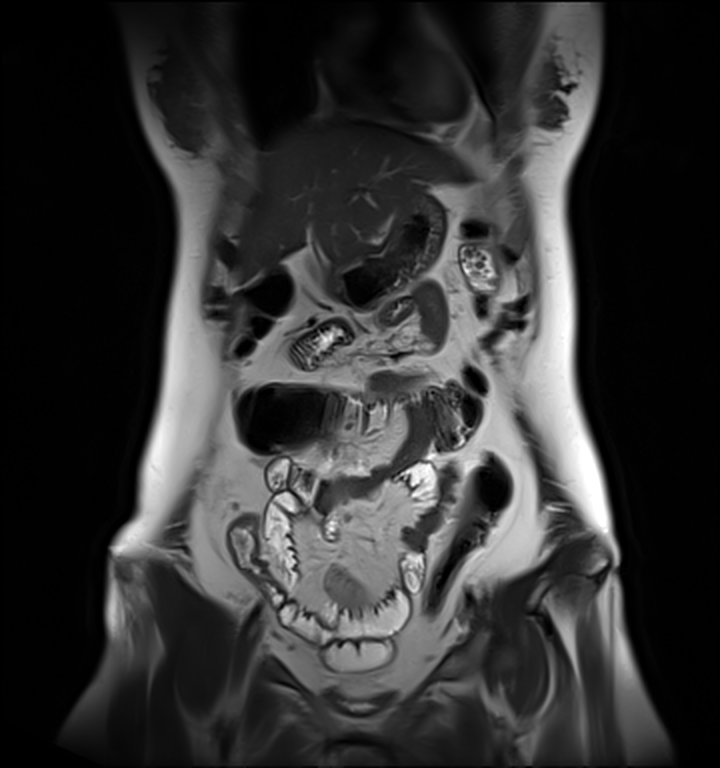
Bowel MRI (enterography), T2-weighted, coronal plane.
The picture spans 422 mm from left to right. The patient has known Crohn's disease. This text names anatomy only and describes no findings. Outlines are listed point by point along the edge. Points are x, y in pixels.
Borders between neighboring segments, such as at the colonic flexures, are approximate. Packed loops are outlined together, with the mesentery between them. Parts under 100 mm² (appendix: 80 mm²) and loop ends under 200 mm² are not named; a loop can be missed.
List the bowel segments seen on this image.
The slice passes through the stomach, the small intestine on both sides of the midline, the transverse colon on both sides of the midline, the descending colon to the left of the midline and the sigmoid colon to the left of the midline.
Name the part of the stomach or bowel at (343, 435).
Transverse colon.
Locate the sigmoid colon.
Outline 454,524 463,541 477,551 463,564 437,617 428,619 422,611 422,596 430,581 432,566.
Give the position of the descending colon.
Outline 486,448 505,462 503,467 511,476 513,493 487,543 476,549 464,541 454,522 472,474 486,461.
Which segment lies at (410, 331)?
Small intestine.